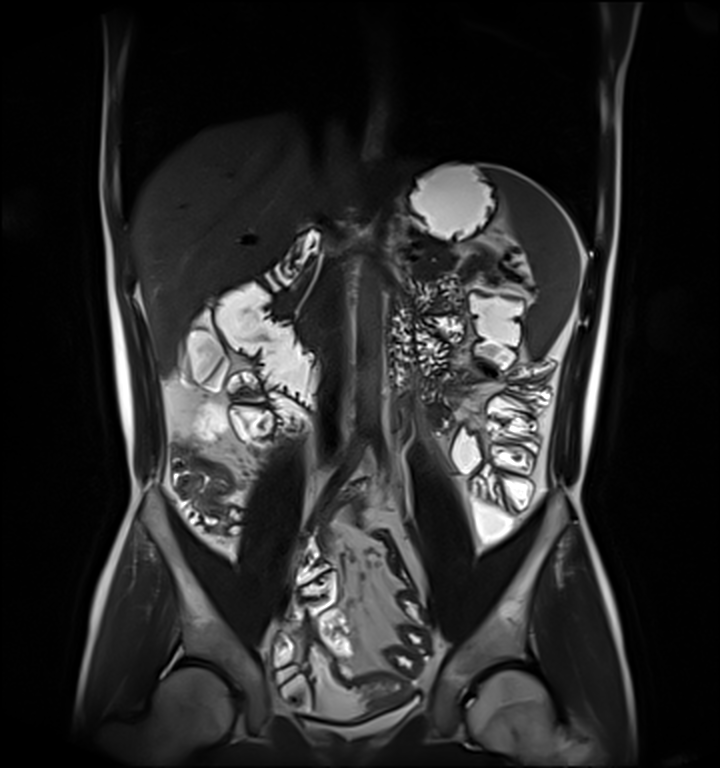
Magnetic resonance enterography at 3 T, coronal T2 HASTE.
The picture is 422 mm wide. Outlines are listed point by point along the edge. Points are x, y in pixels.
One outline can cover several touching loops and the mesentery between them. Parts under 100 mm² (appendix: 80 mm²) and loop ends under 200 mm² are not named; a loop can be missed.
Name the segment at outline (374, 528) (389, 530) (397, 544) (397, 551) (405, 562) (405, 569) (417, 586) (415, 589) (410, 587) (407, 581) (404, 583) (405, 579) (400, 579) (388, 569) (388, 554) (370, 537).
Small intestine.
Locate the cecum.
Outline (174, 444) (191, 444) (201, 454) (201, 467) (207, 478) (205, 491) (223, 496) (229, 502) (231, 511) (221, 521) (203, 527) (188, 521) (182, 502) (170, 483) (170, 454).
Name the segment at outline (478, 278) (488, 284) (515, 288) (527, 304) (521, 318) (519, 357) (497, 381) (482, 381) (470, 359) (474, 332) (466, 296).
Descending colon.
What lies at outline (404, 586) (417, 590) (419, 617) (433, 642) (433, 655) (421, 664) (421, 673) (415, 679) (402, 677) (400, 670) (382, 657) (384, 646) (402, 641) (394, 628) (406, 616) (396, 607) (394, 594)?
Sigmoid colon.
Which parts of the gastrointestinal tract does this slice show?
This slice shows the stomach to the left of the midline, the duodenum to the right of the midline, the small intestine on both sides of the midline, the cecum to the right of the midline, the ascending colon to the right of the midline, the transverse colon to the right of the midline, the descending colon to the left of the midline and the sigmoid colon.